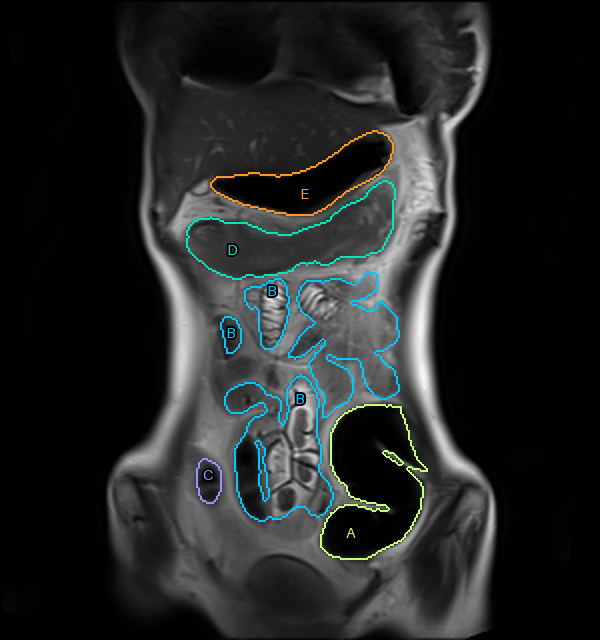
MR enterography, coronal T2-weighted HASTE, with lettered outlines.
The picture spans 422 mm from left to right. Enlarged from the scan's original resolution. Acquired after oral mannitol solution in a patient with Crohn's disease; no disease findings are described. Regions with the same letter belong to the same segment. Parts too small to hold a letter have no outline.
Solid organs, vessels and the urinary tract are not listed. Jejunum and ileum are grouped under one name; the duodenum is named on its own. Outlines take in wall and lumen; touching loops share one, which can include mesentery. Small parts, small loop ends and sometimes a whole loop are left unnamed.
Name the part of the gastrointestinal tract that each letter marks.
A: sigmoid colon
B: small intestine
C: cecum
D: transverse colon
E: stomach